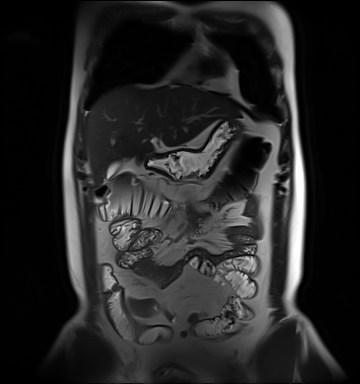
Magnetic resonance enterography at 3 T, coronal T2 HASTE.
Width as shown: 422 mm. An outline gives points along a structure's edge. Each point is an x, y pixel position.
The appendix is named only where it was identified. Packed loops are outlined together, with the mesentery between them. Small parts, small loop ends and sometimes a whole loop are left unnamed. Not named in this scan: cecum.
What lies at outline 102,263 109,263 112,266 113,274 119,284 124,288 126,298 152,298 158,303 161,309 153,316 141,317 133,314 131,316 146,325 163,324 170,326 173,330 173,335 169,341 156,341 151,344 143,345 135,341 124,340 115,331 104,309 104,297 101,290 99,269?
Jejunum/ileum.
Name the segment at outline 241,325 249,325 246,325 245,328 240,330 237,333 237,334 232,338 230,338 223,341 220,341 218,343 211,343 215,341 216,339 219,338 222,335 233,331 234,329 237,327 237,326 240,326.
Sigmoid colon.
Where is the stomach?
Outline 228,118 241,122 244,130 237,139 230,144 207,178 175,181 165,175 144,167 144,159 154,152 166,152 178,148 199,148 213,127 220,121.
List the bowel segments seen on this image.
The slice passes through the stomach on both sides of the midline, the jejunum/ileum on both sides of the midline, the ascending colon to the right of the midline, the transverse colon on both sides of the midline and the sigmoid colon to the left of the midline.